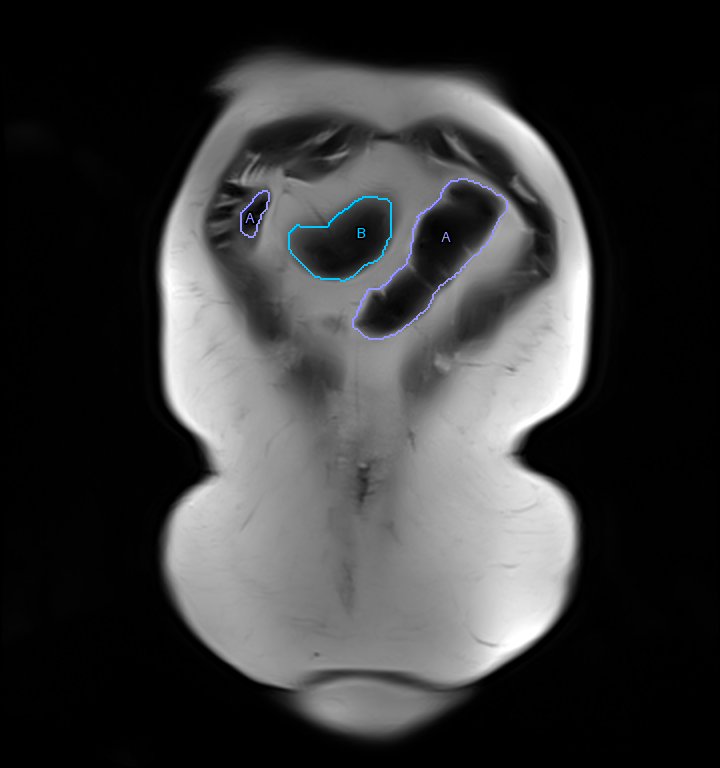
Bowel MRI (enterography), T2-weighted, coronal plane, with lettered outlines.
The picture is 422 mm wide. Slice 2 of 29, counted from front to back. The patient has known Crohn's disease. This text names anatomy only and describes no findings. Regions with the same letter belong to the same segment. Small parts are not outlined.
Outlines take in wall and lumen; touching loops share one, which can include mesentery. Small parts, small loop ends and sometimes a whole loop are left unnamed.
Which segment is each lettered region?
A: transverse colon
B: stomach